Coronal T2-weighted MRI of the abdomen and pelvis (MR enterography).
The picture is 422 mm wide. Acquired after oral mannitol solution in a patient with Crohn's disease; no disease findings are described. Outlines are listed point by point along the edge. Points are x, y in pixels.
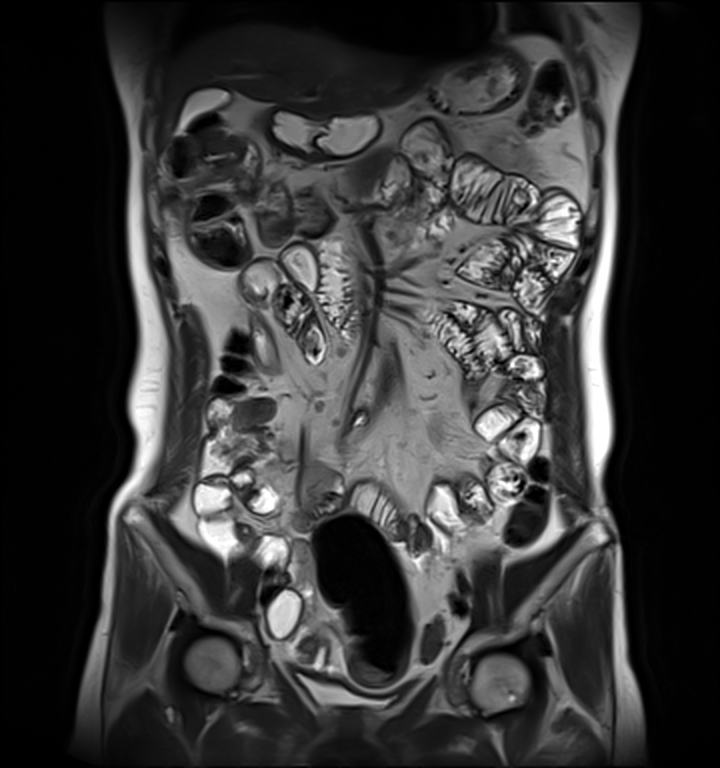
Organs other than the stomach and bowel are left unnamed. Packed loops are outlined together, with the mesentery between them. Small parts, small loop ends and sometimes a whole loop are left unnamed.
This slice shows the stomach on both sides, the small bowel on both sides, the cecum on the right side, the ascending colon on the right side, the transverse colon on both sides, the descending colon on the left side and the sigmoid colon.
The stomach appears in 2 parts: outline (272, 108) (287, 108) (312, 118) (375, 112) (383, 120) (383, 131) (373, 145) (355, 157) (310, 163) (278, 155) (268, 145) (258, 129) (258, 118); outline (496, 46) (515, 50) (529, 68) (525, 89) (511, 107) (479, 117) (452, 117) (432, 107) (428, 88) (444, 66).
The small bowel lies in 4 separate regions: outline (254, 466) (255, 481) (273, 486) (281, 503) (273, 515) (265, 517) (252, 515) (240, 507) (239, 521) (247, 524) (254, 536) (273, 532) (288, 540) (303, 540) (313, 586) (313, 595) (305, 602) (303, 617) (312, 626) (329, 626) (335, 630) (345, 652) (345, 665) (341, 671) (330, 673) (312, 669) (300, 659) (291, 639) (278, 641) (268, 635) (270, 628) (266, 629) (264, 612) (286, 587) (286, 576) (281, 571) (260, 567) (249, 549) (224, 559) (198, 535) (194, 514) (217, 516) (233, 508) (240, 499) (240, 490) (232, 474); outline (290, 240) (310, 244) (322, 240) (339, 242) (355, 284) (357, 321) (353, 335) (344, 339) (321, 318) (327, 351) (319, 365) (310, 365) (296, 342) (283, 329) (274, 327) (279, 363) (277, 369) (268, 371) (254, 363) (250, 336) (240, 329) (250, 310) (240, 297) (236, 280) (248, 262) (260, 256) (275, 258); outline (316, 466) (335, 470) (343, 478) (347, 499) (343, 509) (314, 519) (309, 524) (309, 531) (302, 533) (296, 529) (302, 517) (298, 493) (300, 480); outline (422, 118) (433, 118) (445, 128) (456, 156) (473, 152) (504, 172) (525, 176) (540, 188) (559, 186) (567, 190) (579, 202) (581, 223) (575, 259) (549, 294) (543, 344) (547, 403) (541, 447) (537, 457) (527, 464) (525, 491) (513, 505) (498, 507) (487, 523) (456, 535) (447, 553) (434, 555) (425, 567) (418, 569) (401, 545) (352, 509) (350, 492) (358, 482) (375, 478) (387, 486) (394, 504) (397, 502) (404, 512) (421, 516) (432, 480) (482, 475) (482, 460) (492, 444) (472, 429) (472, 420) (494, 401) (504, 376) (492, 373) (479, 386) (472, 403) (462, 387) (462, 370) (434, 335) (430, 318) (458, 300) (492, 310) (516, 307) (507, 293) (456, 275) (456, 268) (482, 244) (497, 238) (503, 227) (476, 225) (454, 217) (451, 229) (443, 237) (428, 237) (422, 229) (426, 202) (417, 191) (402, 195) (395, 203) (386, 203) (380, 197) (378, 186) (388, 160) (398, 153) (402, 134).
Cecum: outline (214, 392) (238, 400) (269, 396) (275, 400) (277, 411) (267, 424) (271, 434) (267, 453) (260, 455) (253, 467) (231, 474) (239, 490) (237, 503) (217, 515) (204, 515) (192, 511) (190, 498) (198, 477) (204, 410).
The ascending colon appears in 2 parts: outline (172, 180) (190, 188) (221, 184) (215, 189) (233, 198) (233, 211) (241, 216) (251, 244) (251, 257) (243, 265) (218, 271) (190, 253) (178, 224) (166, 211); outline (234, 328) (239, 328) (249, 338) (249, 349) (243, 356) (249, 364) (249, 371) (245, 375) (233, 376) (243, 386) (239, 395) (216, 393) (212, 382) (226, 373) (222, 369) (222, 358) (226, 355) (226, 340).
The transverse colon appears in 3 parts: outline (202, 112) (211, 112) (221, 120) (224, 136) (237, 136) (259, 148) (261, 187) (255, 199) (238, 199) (235, 181) (190, 187) (168, 173) (168, 148) (174, 140) (188, 135) (190, 122); outline (276, 186) (287, 192) (290, 202) (304, 192) (313, 194) (333, 218) (331, 231) (323, 235) (302, 235) (292, 231) (283, 247) (272, 249) (264, 245) (258, 231) (258, 214); outline (548, 60) (565, 66) (575, 109) (559, 125) (548, 127) (537, 137) (526, 137) (518, 127) (518, 118) (526, 109) (538, 68).
Descending colon: outline (534, 458) (543, 458) (549, 464) (549, 477) (543, 483) (534, 481) (528, 471) (528, 464).
The sigmoid colon appears in 3 parts: outline (346, 512) (367, 518) (395, 546) (411, 590) (415, 635) (409, 667) (403, 677) (381, 687) (366, 687) (348, 673) (350, 638) (344, 633) (340, 610) (322, 599) (316, 585) (312, 534) (322, 522); outline (434, 616) (443, 618) (447, 645) (437, 652) (433, 661) (422, 663) (424, 626); outline (532, 486) (541, 486) (549, 494) (547, 525) (529, 545) (510, 547) (502, 539) (502, 528) (510, 508) (521, 502).